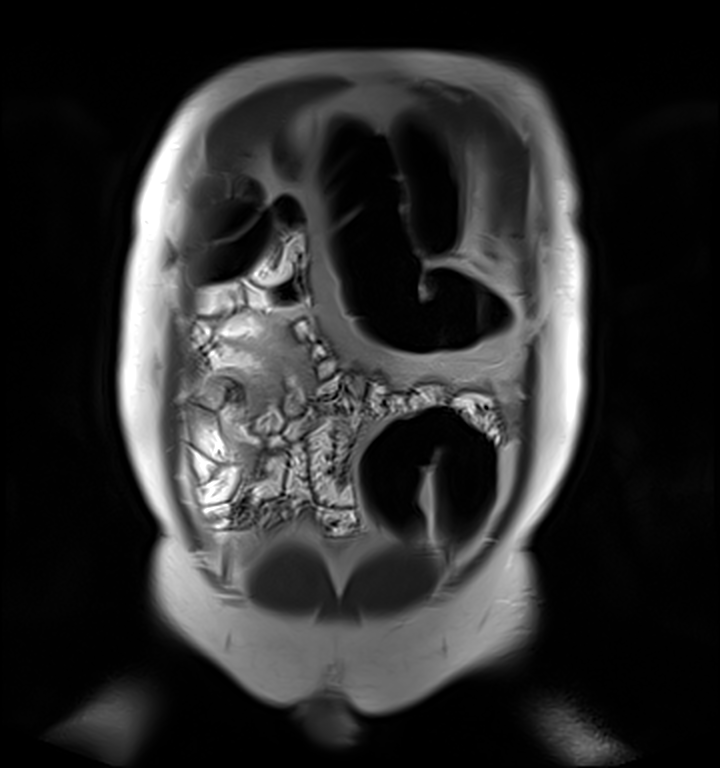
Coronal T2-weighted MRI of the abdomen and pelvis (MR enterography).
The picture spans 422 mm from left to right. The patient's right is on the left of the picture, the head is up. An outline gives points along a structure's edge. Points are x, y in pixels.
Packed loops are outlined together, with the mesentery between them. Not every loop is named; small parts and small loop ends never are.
The slice passes through the stomach to the left of the midline, the small intestine (jejunum and ileum) on both sides of the midline, the transverse colon on both sides of the midline and the sigmoid colon.
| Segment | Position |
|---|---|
| stomach | outline 412,108 429,112 451,130 465,160 467,233 456,239 445,255 433,259 418,257 406,241 404,222 414,188 402,171 396,142 388,135 394,116 |
| small intestine (jejunum and ileum) | outline 250,226 269,228 274,236 294,230 307,236 313,290 309,307 290,307 268,319 267,329 256,346 265,348 284,320 300,314 313,316 331,340 344,368 359,368 368,374 381,372 396,390 407,390 420,380 441,380 454,388 475,386 491,390 507,420 509,441 497,450 496,457 486,434 449,407 406,415 383,431 383,423 366,427 357,436 347,462 347,473 357,494 359,531 349,539 332,541 309,523 288,523 271,535 261,536 255,565 240,569 235,574 239,587 228,591 204,569 198,555 206,524 192,495 178,410 190,391 188,370 194,361 186,343 186,330 194,319 194,264 214,230 233,234, excluding the area inside outline 236,376 277,382 281,386 281,395 263,409 252,411 248,407 246,388 and outline 228,440 238,446 245,446 253,450 253,463 247,473 244,471 244,466 240,463 238,450 232,447 |
| transverse colon | outline 278,140 287,142 301,162 301,175 295,181 284,179 272,163 272,146; outline 338,116 367,124 389,150 393,169 385,175 397,184 397,223 421,272 419,295 430,297 426,285 430,270 443,268 469,274 509,304 515,319 507,331 461,351 429,355 380,345 358,331 342,307 340,282 326,247 332,228 316,181 326,126; outline 482,238 485,238 499,254 499,259 487,273 476,269 470,263 472,254 482,245 |
| sigmoid colon | outline 436,408 453,410 458,418 485,434 497,458 495,507 475,539 453,555 446,553 434,525 432,474 442,461 445,447 435,450 423,470 419,490 419,505 425,514 423,533 402,539 378,527 366,509 362,491 360,466 372,440 390,424 |